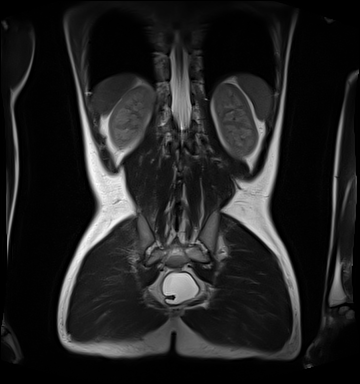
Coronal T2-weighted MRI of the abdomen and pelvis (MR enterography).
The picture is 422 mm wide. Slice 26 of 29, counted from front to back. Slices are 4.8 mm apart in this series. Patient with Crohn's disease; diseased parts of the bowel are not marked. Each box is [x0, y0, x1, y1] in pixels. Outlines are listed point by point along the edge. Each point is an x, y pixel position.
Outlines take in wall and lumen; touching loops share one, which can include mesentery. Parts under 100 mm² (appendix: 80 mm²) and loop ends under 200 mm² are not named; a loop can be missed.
Rectum: box [160, 271, 200, 305].